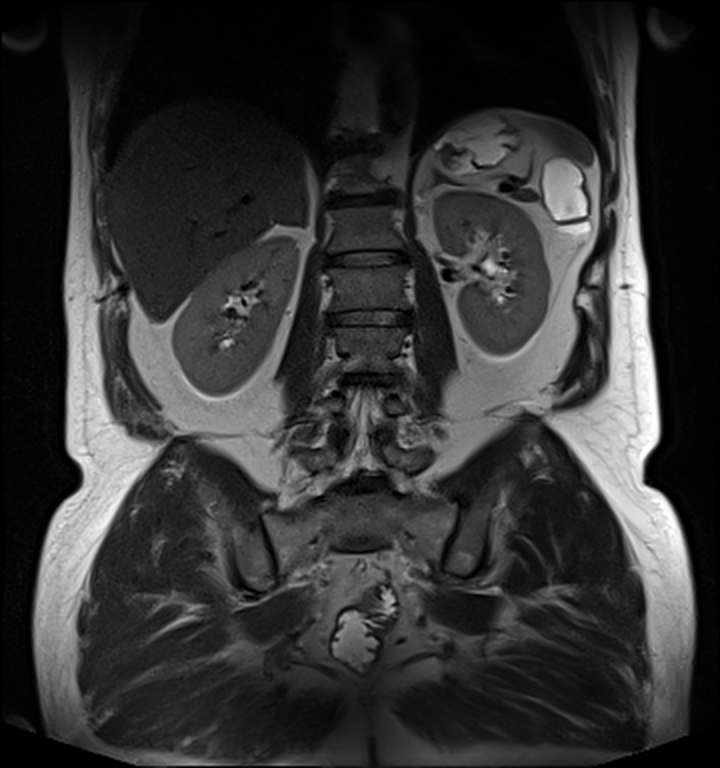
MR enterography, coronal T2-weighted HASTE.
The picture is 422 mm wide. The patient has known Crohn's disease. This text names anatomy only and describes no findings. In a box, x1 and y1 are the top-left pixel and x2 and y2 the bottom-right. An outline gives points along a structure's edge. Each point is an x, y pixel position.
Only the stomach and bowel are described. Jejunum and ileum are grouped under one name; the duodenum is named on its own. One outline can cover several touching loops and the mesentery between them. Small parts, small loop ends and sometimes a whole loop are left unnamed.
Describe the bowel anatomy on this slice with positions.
Seen on this image: the stomach to the left of the midline, the transverse colon to the left of the midline, the descending colon to the left of the midline and the rectum.
The stomach occupies box x1=430 y1=116 x2=521 y2=177.
Transverse colon: box x1=538 y1=154 x2=585 y2=191.
The descending colon lies at box x1=542 y1=186 x2=591 y2=237.
Rectum: box x1=328 y1=582 x2=399 y2=679.